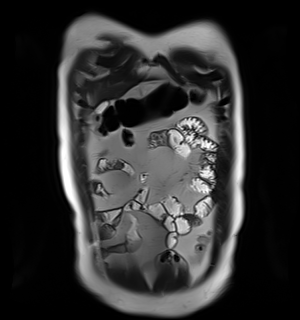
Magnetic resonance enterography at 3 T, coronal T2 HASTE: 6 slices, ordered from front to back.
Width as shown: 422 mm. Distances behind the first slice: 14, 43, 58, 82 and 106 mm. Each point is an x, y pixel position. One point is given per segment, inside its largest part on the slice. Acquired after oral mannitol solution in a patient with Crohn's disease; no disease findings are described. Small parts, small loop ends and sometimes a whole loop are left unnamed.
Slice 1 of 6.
Small bowel (207, 145), transverse colon (167, 99), sigmoid colon (199, 249).
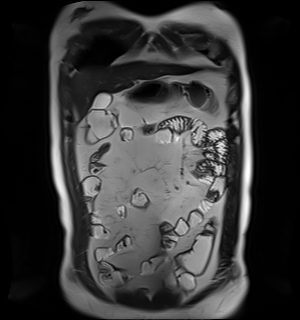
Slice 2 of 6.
Stomach (154, 92), small bowel (218, 170), ascending colon (89, 139), transverse colon (103, 123), descending colon (211, 105), sigmoid colon (195, 261).
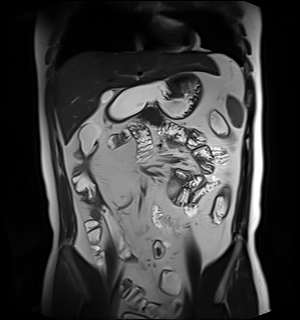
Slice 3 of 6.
Stomach (177, 98), small bowel (190, 213), cecum (93, 207), ascending colon (84, 182), descending colon (218, 125), sigmoid colon (170, 283).
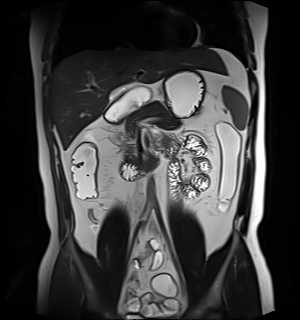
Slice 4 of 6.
Stomach (184, 91), duodenum (129, 171), small bowel (204, 185), appendix (90, 216), ascending colon (84, 160), descending colon (230, 141), sigmoid colon (164, 284).
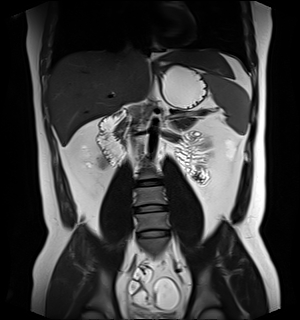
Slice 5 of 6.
Stomach (183, 88), duodenum (111, 145), small bowel (204, 175), descending colon (231, 146), rectum (166, 295).
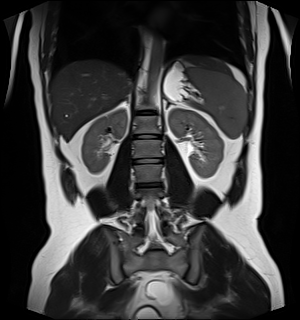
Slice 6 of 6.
Stomach (175, 86), rectum (156, 289).
Summary: stomach (slices 2, 3, 4, 5 and 6); duodenum (slices 4 and 5); small bowel (slices 1, 2, 3, 4 and 5); appendix (slice 4); cecum (slice 3); ascending colon (slices 2, 3 and 4); transverse colon (slices 1 and 2); descending colon (slices 2, 3, 4 and 5); sigmoid colon (slices 1, 2, 3 and 4); rectum (slices 5 and 6).